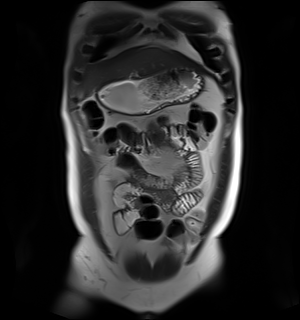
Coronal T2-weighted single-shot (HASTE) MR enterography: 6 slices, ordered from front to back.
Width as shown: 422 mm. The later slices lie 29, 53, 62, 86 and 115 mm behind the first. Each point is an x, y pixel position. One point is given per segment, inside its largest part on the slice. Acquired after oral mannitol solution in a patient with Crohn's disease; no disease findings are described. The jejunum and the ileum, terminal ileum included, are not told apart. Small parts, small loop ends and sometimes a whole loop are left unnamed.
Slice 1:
Stomach (133, 96), small bowel (190, 145), transverse colon (200, 123), descending colon (197, 226), sigmoid colon (148, 228).
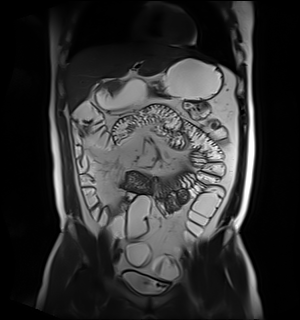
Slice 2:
Stomach (189, 79), small bowel (216, 156), ascending colon (77, 125), transverse colon (87, 110), descending colon (204, 207), sigmoid colon (138, 254).
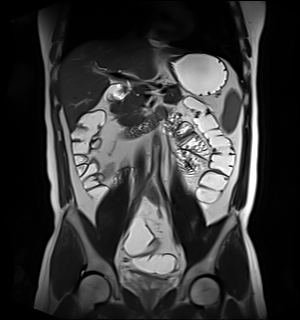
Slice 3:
Stomach (201, 74), duodenum (163, 117), small bowel (190, 143), cecum (78, 159), ascending colon (89, 127), transverse colon (194, 104), descending colon (212, 182), sigmoid colon (139, 235), rectum (155, 245).
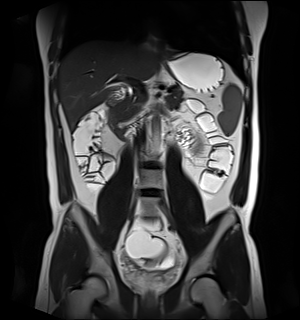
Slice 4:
Stomach (203, 73), duodenum (126, 134), small bowel (98, 178), cecum (81, 154), ascending colon (90, 126), transverse colon (190, 102), descending colon (221, 158), sigmoid colon (136, 244), rectum (158, 248).
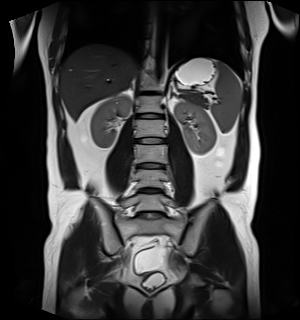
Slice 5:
Stomach (199, 71), descending colon (219, 160), rectum (148, 263).
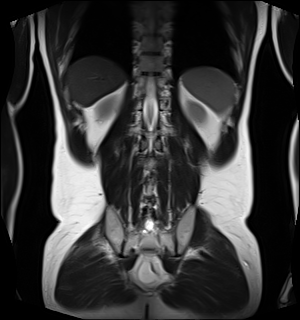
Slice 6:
Rectum (146, 274).
Course from stomach to rectum: stomach on slices 1, 2, 3, 4 and 5; duodenum on slices 3 and 4; small bowel on slices 1, 2, 3 and 4; cecum on slices 3 and 4; ascending colon on slices 2, 3 and 4; transverse colon on slices 1, 2, 3 and 4; descending colon on slices 1, 2, 3, 4 and 5; sigmoid colon on slices 1, 2, 3 and 4; rectum on slices 3, 4, 5 and 6.